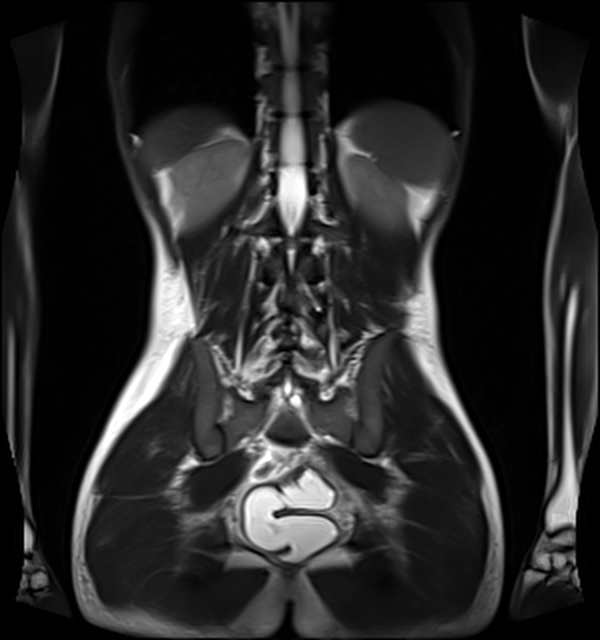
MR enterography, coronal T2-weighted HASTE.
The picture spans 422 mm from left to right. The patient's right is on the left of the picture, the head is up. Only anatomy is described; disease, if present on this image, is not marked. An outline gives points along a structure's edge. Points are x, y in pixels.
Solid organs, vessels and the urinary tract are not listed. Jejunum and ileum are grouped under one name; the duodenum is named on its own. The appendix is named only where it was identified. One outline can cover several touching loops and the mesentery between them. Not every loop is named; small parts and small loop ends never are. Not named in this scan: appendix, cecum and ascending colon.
{"small intestine": "outline 264,452 275,454 282,464 289,464 293,473 285,479 254,483 248,475 248,468", "sigmoid colon": "outline 304,462 309,462 321,470 325,479 309,483 296,481 292,475 294,468", "rectum": "outline 290,476 300,484 329,480 337,490 337,501 327,513 341,530 339,539 299,565 278,561 273,555 250,545 240,533 240,500 244,492 250,486 277,482"}